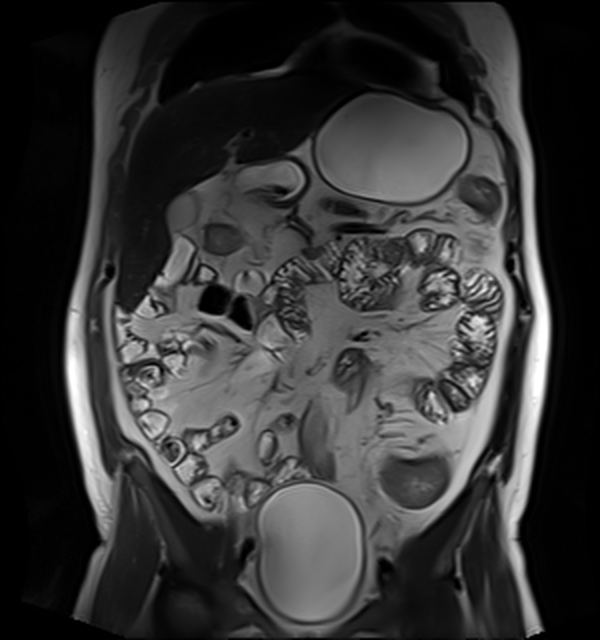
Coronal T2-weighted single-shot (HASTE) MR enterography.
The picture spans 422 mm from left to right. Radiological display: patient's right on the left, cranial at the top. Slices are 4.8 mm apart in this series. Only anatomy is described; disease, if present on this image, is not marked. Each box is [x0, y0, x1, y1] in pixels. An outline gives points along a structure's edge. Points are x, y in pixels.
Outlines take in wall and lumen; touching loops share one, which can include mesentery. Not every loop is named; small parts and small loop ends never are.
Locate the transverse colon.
Box [202, 222, 245, 257]; box [458, 174, 495, 207].
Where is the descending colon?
Outline 434,450 441,450 451,458 453,481 449,485 440,485 424,465 424,458; outline 494,184 501,194 501,207 492,223 484,221 474,208 484,203 486,196 492,193.
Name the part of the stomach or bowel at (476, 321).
Small intestine (jejunum and ileum).
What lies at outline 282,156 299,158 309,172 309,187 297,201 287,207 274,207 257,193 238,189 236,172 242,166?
Stomach.
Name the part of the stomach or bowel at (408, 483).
Sigmoid colon.
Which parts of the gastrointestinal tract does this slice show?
The slice passes through the stomach on both sides of the midline, the small intestine (jejunum and ileum) on both sides of the midline, the transverse colon on both sides of the midline, the descending colon to the left of the midline and the sigmoid colon.